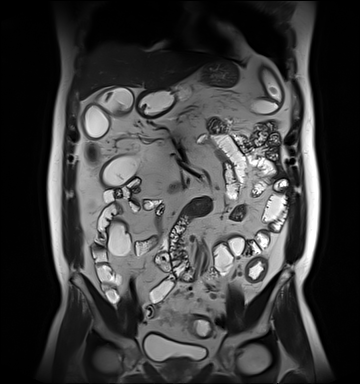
Coronal T2-weighted MRI of the abdomen and pelvis (MR enterography).
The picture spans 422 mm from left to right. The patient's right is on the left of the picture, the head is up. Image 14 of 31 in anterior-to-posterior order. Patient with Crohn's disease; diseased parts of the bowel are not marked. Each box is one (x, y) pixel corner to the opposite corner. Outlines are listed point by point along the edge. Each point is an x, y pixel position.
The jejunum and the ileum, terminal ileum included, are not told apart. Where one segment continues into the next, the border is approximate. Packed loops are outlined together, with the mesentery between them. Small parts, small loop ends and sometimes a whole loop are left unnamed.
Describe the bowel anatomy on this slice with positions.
Seen on this image: the stomach on both sides of the midline, the small intestine on both sides of the midline, the transverse colon on both sides of the midline and the sigmoid colon.
The stomach appears in 2 parts: box (135, 84) to (190, 118); box (202, 61) to (239, 87).
The small intestine lies in 3 separate regions: outline 135,175 141,179 140,191 135,195 139,201 145,198 161,199 164,204 164,211 160,222 162,237 168,234 183,207 193,198 208,196 213,203 211,211 204,216 193,218 183,233 188,259 196,272 195,280 192,282 177,281 174,287 159,304 157,315 149,319 144,317 143,306 150,302 149,291 151,288 167,275 153,261 157,249 153,248 141,256 137,256 132,248 124,256 115,256 107,253 110,266 122,277 122,281 117,287 120,298 115,304 113,304 106,298 100,288 89,248 97,232 96,222 98,215 104,206 102,199 103,191 106,188 119,187, not counting the area inside outline 119,200 125,201 130,211 135,214 141,209 145,211 153,211 156,234 152,234 146,238 133,241 132,236 129,232 128,224 119,217 124,212 124,208 119,202; outline 213,116 220,119 232,119 231,130 246,136 251,134 258,122 271,119 276,120 279,123 277,130 281,137 280,163 284,176 289,183 288,212 281,230 278,233 270,235 268,246 259,255 235,258 228,274 213,278 208,275 207,270 213,263 212,246 217,241 224,240 232,234 239,234 246,239 251,239 259,229 264,228 266,225 261,220 261,216 265,203 273,191 269,185 259,196 251,196 250,193 253,184 261,179 263,174 257,168 248,165 237,198 229,199 226,196 222,164 215,153 214,146 210,143 198,144 196,142 199,135 208,132 206,121; box (229, 204) to (246, 221).
The transverse colon appears in 3 parts: outline 118,86 126,87 133,92 132,109 123,116 110,116 110,127 107,133 101,138 95,140 100,146 100,160 97,165 92,166 87,162 82,152 83,144 89,139 83,132 81,115 86,105 93,102 100,92; box (99, 154) to (140, 187); box (249, 63) to (284, 115).
The sigmoid colon lies in 2 separate regions: outline 168,312 172,312 179,316 192,314 207,316 213,325 212,334 204,339 196,337 190,333 187,327 179,320 168,320 166,317; box (245, 256) to (267, 283).